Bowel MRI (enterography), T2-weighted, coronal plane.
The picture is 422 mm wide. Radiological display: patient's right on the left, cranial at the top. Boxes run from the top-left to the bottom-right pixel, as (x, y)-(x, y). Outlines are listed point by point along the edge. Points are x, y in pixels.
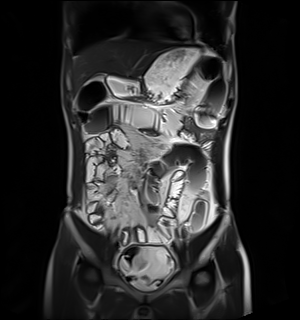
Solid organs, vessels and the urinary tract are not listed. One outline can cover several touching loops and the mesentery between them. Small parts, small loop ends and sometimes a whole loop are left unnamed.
This slice shows the stomach on both sides of the midline, the small bowel on both sides of the midline, the transverse colon on both sides of the midline, the descending colon to the left of the midline and the sigmoid colon.
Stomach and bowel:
- Stomach: outline (179, 45) (201, 45) (203, 46) (205, 52) (204, 56) (197, 62) (193, 72) (188, 76) (178, 98) (175, 101) (165, 105) (156, 105) (145, 101) (118, 99) (112, 96) (104, 81) (106, 75) (118, 74) (140, 79) (143, 72) (160, 52)
- Small bowel: outline (115, 123) (120, 123) (117, 125) (125, 133) (130, 143) (130, 148) (127, 150) (119, 148) (116, 151) (117, 163) (122, 168) (120, 176) (107, 178) (112, 172) (112, 170) (108, 167) (104, 174) (105, 182) (99, 186) (99, 191) (103, 194) (105, 194) (114, 186) (117, 190) (113, 206) (106, 205) (103, 197) (99, 202) (104, 208) (105, 225) (105, 228) (100, 231) (96, 230) (89, 223) (85, 211) (86, 162) (84, 158) (84, 142) (90, 137) (97, 136) (100, 133) (108, 130); outline (176, 170) (181, 170) (185, 174) (175, 216) (178, 225) (178, 233) (165, 244) (145, 244) (134, 241) (132, 232) (130, 242) (125, 246) (121, 245) (119, 235) (124, 227) (132, 228) (136, 225) (141, 225) (144, 227) (148, 225) (151, 227) (155, 225) (157, 219) (161, 215) (170, 182) (169, 179) (172, 173); box (129, 182)-(140, 200); outline (145, 130) (156, 132) (159, 134) (159, 135) (157, 136) (145, 136) (139, 131); outline (187, 116) (192, 117) (197, 127) (204, 130) (214, 131) (213, 145) (210, 151) (205, 151) (195, 142) (190, 143) (181, 139) (178, 136) (178, 133) (184, 127) (185, 119)
- Transverse colon: outline (205, 56) (215, 56) (222, 61) (224, 78) (219, 77) (207, 85) (199, 103) (184, 116) (183, 125) (175, 136) (168, 137) (153, 130) (139, 130) (128, 124) (120, 122) (115, 122) (106, 130) (96, 134) (82, 133) (76, 117) (75, 100) (80, 89) (84, 85) (93, 80) (101, 81) (107, 92) (107, 98) (104, 103) (140, 102) (160, 113) (163, 108) (177, 106) (186, 101) (185, 98) (180, 97) (178, 99) (189, 76) (194, 72) (198, 62)
- Descending colon: outline (204, 190) (208, 191) (210, 195) (210, 198) (208, 201) (209, 210) (204, 227) (198, 232) (190, 224) (189, 217) (196, 200) (195, 198) (199, 197) (199, 194); outline (219, 78) (224, 79) (227, 86) (227, 96) (224, 107) (217, 126) (213, 129) (204, 129) (196, 125) (192, 115) (192, 110) (200, 103) (208, 85)
- Sigmoid colon: outline (176, 142) (197, 145) (202, 150) (207, 162) (207, 182) (198, 194) (198, 196) (194, 198) (195, 200) (188, 217) (189, 224) (197, 232) (195, 234) (189, 234) (183, 228) (182, 225) (178, 224) (177, 220) (178, 203) (183, 192) (184, 184) (186, 182) (185, 172) (187, 170) (186, 165) (177, 166) (160, 179) (158, 185) (159, 213) (154, 225) (151, 226) (149, 224) (148, 219) (141, 208) (140, 197) (142, 194) (146, 171) (150, 168) (152, 163) (159, 161) (163, 155) (170, 150) (172, 145)